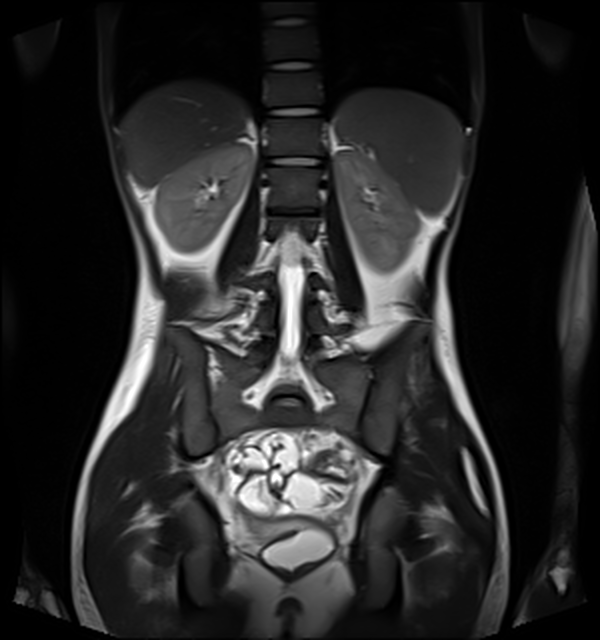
Bowel MRI (enterography), T2-weighted, coronal plane.
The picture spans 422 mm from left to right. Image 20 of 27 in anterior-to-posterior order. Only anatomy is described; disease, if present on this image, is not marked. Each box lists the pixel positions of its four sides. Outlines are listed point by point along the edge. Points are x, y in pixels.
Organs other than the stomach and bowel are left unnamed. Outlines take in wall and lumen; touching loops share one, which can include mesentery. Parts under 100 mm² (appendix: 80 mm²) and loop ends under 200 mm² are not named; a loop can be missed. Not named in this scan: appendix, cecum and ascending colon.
The small intestine is seen at box left=226, top=432, right=357, bottom=517.
The sigmoid colon is seen at outline (320, 450) (331, 450) (337, 456) (347, 472) (345, 479) (314, 473) (302, 467).
Rectum: box left=258, top=518, right=337, bottom=575.